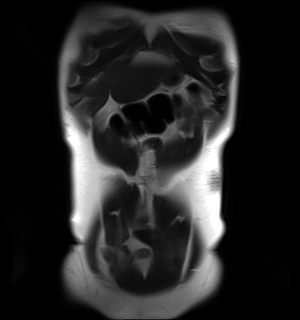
MR enterography, coronal T2-weighted HASTE: 5 images, anterior to posterior.
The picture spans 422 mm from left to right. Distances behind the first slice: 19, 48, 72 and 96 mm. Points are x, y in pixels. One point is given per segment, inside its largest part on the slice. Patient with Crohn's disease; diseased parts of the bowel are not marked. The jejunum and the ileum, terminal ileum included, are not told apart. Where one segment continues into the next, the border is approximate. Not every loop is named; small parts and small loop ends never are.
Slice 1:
Stomach (175, 78), small intestine (119, 241), transverse colon (152, 117), sigmoid colon (145, 235).
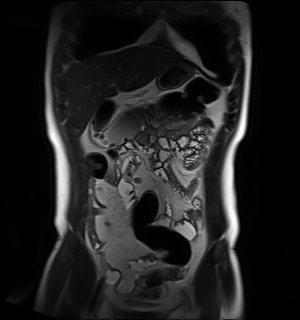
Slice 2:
Stomach (174, 76), small intestine (190, 227), transverse colon (198, 93), sigmoid colon (178, 250).
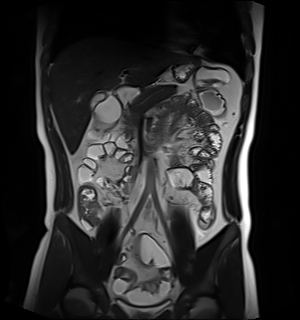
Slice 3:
Stomach (182, 70), duodenum (127, 93), small intestine (214, 138), cecum (84, 202), ascending colon (90, 191), transverse colon (106, 114), descending colon (212, 101), sigmoid colon (180, 178).
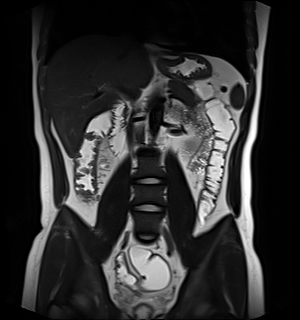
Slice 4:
Stomach (190, 68), duodenum (117, 142), small intestine (201, 171), cecum (86, 198), ascending colon (85, 170), transverse colon (204, 89), descending colon (224, 127), sigmoid colon (140, 258), rectum (158, 276).
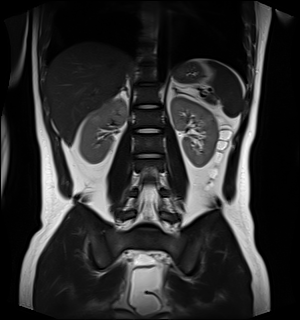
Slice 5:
Stomach (192, 72), descending colon (225, 131), sigmoid colon (142, 260), rectum (144, 281).
In order along the tract: stomach (slices 1, 2, 3, 4 and 5); duodenum (slices 3 and 4); small intestine (slices 1, 2, 3 and 4); cecum (slices 3 and 4); ascending colon (slices 3 and 4); transverse colon (slices 1, 2, 3 and 4); descending colon (slices 3, 4 and 5); sigmoid colon (slices 1, 2, 3, 4 and 5); rectum (slices 4 and 5).